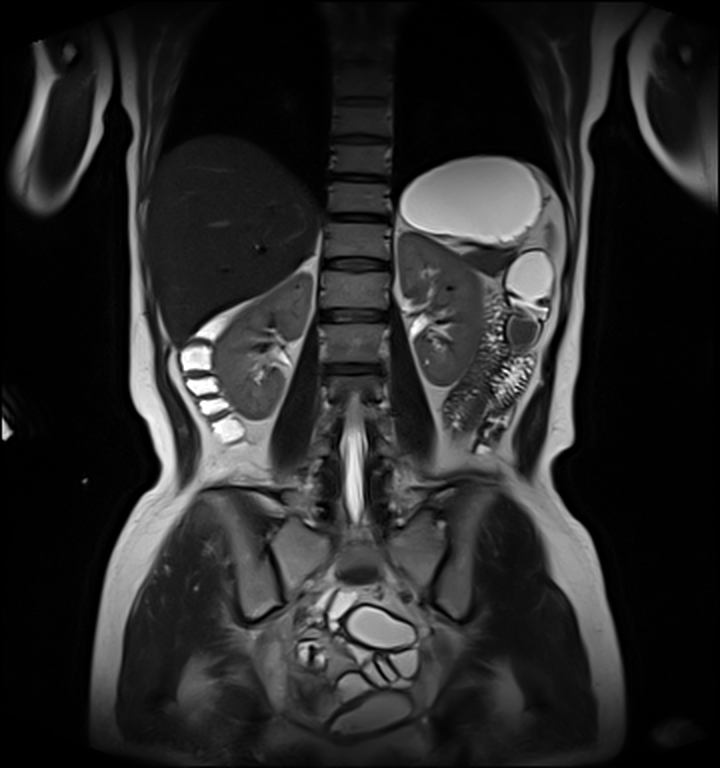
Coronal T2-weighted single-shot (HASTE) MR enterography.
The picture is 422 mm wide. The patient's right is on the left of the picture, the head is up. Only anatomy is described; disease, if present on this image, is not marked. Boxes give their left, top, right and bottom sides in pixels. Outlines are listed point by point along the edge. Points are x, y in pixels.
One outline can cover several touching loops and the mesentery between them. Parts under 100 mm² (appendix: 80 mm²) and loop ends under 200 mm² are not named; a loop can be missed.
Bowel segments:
- Stomach: box left=400, top=152, right=545, bottom=247
- Small intestine: outline (346, 580) (357, 588) (357, 599) (341, 616) (343, 633) (364, 648) (382, 652) (395, 652) (419, 644) (419, 677) (407, 687) (380, 687) (342, 701) (323, 717) (310, 717) (298, 707) (284, 685) (284, 676) (291, 674) (305, 694) (318, 684) (335, 686) (340, 674) (353, 672) (356, 668) (324, 628) (318, 627) (301, 637) (315, 638) (325, 646) (327, 669) (317, 675) (302, 671) (292, 655) (292, 648) (298, 641) (292, 631) (292, 616) (304, 598) (307, 600) (310, 594) (319, 594) (326, 586); outline (478, 274) (490, 286) (503, 290) (507, 315) (501, 333) (507, 357) (531, 354) (535, 365) (517, 399) (505, 409) (490, 409) (477, 429) (454, 437) (442, 429) (438, 404) (472, 357) (480, 325)
- Ascending colon: outline (236, 306) (245, 307) (219, 334) (213, 346) (213, 369) (221, 382) (223, 395) (245, 422) (249, 437) (245, 445) (224, 447) (216, 441) (216, 434) (206, 427) (194, 402) (182, 387) (176, 350) (182, 344) (189, 344) (210, 320)
- Descending colon: outline (514, 400) (513, 419) (493, 453) (489, 457) (472, 457) (470, 448) (488, 412) (505, 410); box left=502, top=248, right=555, bottom=357
- Sigmoid colon: box left=342, top=604, right=419, bottom=651
- Rectum: outline (380, 688) (409, 690) (415, 698) (415, 711) (397, 723) (361, 737) (340, 737) (324, 729) (328, 714) (336, 708)